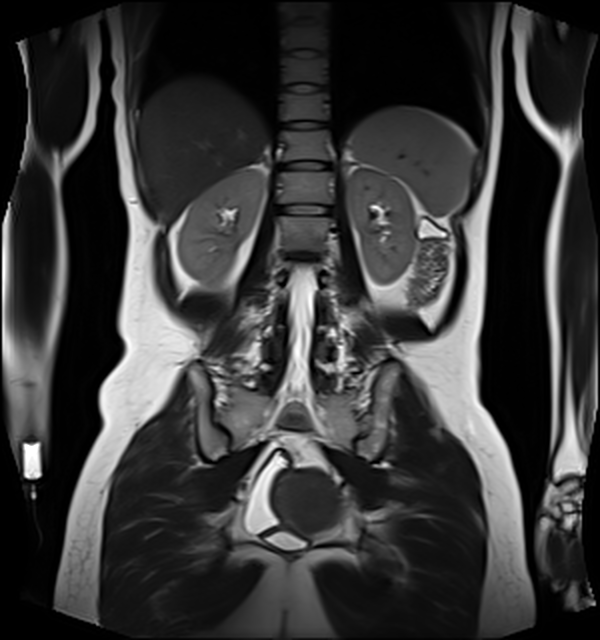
Bowel MRI (enterography), T2-weighted, coronal plane.
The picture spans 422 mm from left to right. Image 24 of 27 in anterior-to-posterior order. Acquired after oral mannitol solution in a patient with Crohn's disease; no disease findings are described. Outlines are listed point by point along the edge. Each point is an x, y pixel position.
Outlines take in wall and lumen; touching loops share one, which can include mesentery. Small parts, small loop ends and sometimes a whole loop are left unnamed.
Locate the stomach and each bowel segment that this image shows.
Jejunum/ileum: outline 432,240 445,240 451,248 445,289 439,303 412,307 406,301 406,286 412,277 420,246.
Descending colon: outline 420,214 441,220 449,232 449,239 432,239 425,243 418,241 414,232.
The rectum lies at outline 278,446 285,448 293,461 289,469 275,478 271,488 271,505 284,528 309,540 309,547 301,551 278,549 242,527 242,514 252,482 268,454.